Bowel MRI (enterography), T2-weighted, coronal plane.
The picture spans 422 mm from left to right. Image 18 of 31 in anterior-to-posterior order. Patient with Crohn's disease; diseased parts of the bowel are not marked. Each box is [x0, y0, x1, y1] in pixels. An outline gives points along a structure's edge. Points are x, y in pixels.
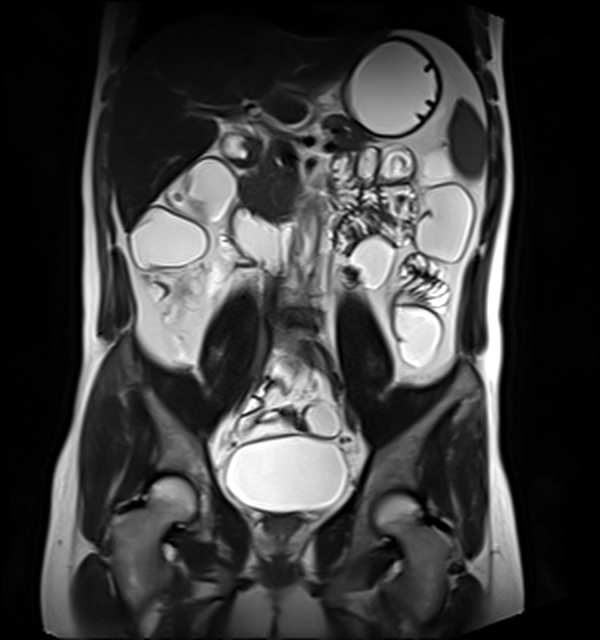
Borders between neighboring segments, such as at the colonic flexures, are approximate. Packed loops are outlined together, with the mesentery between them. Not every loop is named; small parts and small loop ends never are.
The slice passes through the stomach on both sides of the midline, the duodenum on both sides of the midline, the small intestine on both sides of the midline, the cecum on the patient's right, the ascending colon on the patient's right, the descending colon on the patient's left and the sigmoid colon.
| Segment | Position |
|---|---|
| stomach | box [216, 128, 263, 169]; box [340, 36, 443, 139] |
| duodenum | outline 342,148 357,166 363,201 339,226 333,240 333,255 322,257 309,273 300,267 299,285 295,289 284,289 257,263 242,255 228,235 230,212 236,204 241,204 258,216 293,218 299,224 300,234 306,231 302,218 309,214 317,226 311,247 319,252 322,249 320,238 324,235 324,222 320,218 328,211 324,168 326,160 |
| small intestine | outline 224,228 227,228 227,235 235,242 241,255 247,256 261,269 257,273 248,271 249,277 234,283 223,295 212,297 208,293 210,268 217,264 223,272 223,279 227,280 228,272 234,267 230,265 218,243 218,234; outline 276,356 291,356 295,360 295,387 289,393 282,393 277,385 270,385 265,392 265,403 253,411 263,414 266,410 289,402 299,412 299,429 305,435 300,433 295,437 284,437 278,433 241,449 226,447 230,439 228,430 236,419 238,410 246,405 258,386 266,381 270,375 272,360; outline 370,142 384,148 407,146 417,154 419,167 413,174 413,189 417,194 413,231 403,247 394,247 383,235 368,233 360,237 345,255 334,257 334,240 340,226 348,214 366,199 358,166 348,150 357,150; outline 410,252 414,256 423,254 439,260 439,273 449,288 445,313 438,315 433,309 422,305 424,298 421,295 396,291 398,262 |
| cecum | box [146, 280, 171, 301] |
| ascending colon | box [126, 154, 237, 271] |
| descending colon | outline 394,292 415,294 416,296 421,296 423,301 419,305 416,305 415,303 396,303 395,305 392,305 390,300 392,299 392,294; box [412, 142, 475, 265] |
| sigmoid colon | box [300, 398, 343, 441]; outline 368,234 387,238 399,250 393,271 381,287 354,291 351,295 344,293 338,287 336,272 350,248; box [388, 304, 445, 369] |